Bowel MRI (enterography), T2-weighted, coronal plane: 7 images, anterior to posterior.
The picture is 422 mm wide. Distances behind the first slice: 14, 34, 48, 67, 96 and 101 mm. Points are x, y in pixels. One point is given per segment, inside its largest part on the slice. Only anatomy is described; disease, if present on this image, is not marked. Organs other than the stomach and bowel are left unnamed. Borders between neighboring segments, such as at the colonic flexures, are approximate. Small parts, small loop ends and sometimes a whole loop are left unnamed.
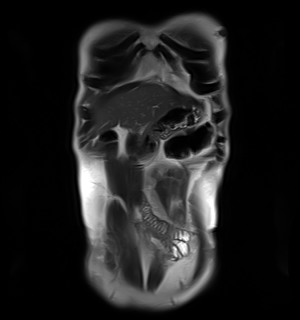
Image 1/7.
Stomach (142, 147), small bowel (183, 246), transverse colon (194, 140).
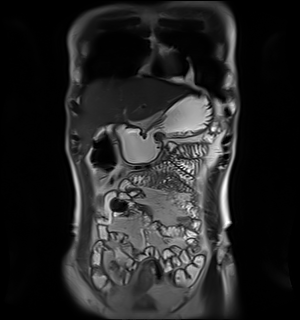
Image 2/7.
Stomach (190, 115), small bowel (191, 234), transverse colon (103, 158), sigmoid colon (186, 277).
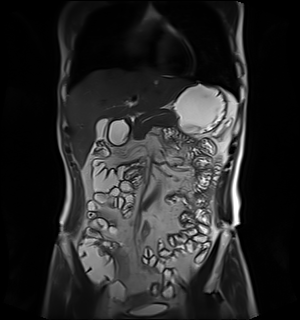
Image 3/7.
Stomach (200, 108), duodenum (168, 134), small bowel (205, 230), cecum (99, 265), ascending colon (90, 236), transverse colon (104, 179), sigmoid colon (168, 292).
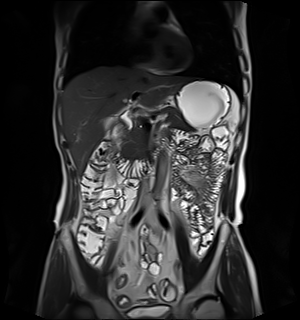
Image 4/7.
Stomach (204, 104), duodenum (139, 168), small bowel (184, 203), cecum (92, 252), ascending colon (92, 182), transverse colon (96, 160), descending colon (221, 141), sigmoid colon (167, 292).
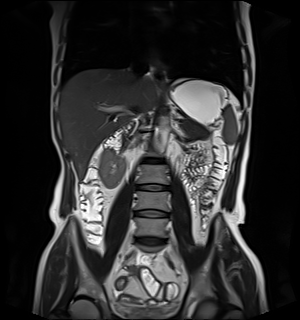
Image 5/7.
Stomach (203, 101), duodenum (115, 142), small bowel (206, 168), ascending colon (91, 199), descending colon (218, 172), sigmoid colon (155, 289).
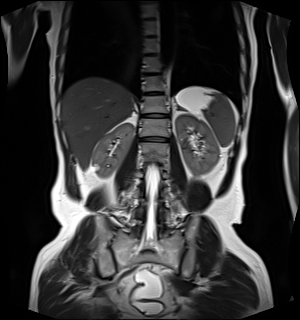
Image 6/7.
Stomach (194, 99), sigmoid colon (144, 275), rectum (144, 297).
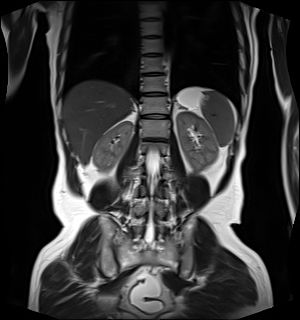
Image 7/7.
Stomach (191, 98), sigmoid colon (144, 276), rectum (145, 296).
Course from stomach to rectum: stomach on images 1, 2, 3, 4, 5, 6 and 7; duodenum on images 3, 4 and 5; small bowel on images 1, 2, 3, 4 and 5; cecum on images 3 and 4; ascending colon on images 3, 4 and 5; transverse colon on images 1, 2, 3 and 4; descending colon on images 4 and 5; sigmoid colon on images 2, 3, 4, 5, 6 and 7; rectum on images 6 and 7.